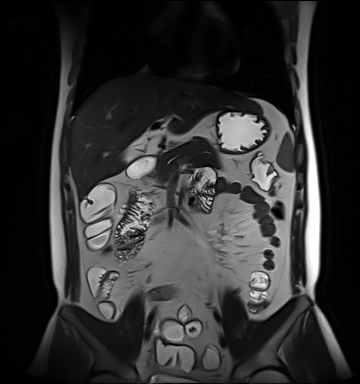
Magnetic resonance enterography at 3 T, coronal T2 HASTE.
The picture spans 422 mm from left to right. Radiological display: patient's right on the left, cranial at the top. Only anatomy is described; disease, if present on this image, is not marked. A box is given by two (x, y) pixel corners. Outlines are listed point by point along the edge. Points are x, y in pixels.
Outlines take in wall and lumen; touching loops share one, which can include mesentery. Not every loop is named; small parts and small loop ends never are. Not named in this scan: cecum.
The stomach lies in 2 separate regions: box (125, 155)-(157, 179); box (215, 110)-(271, 154).
The duodenum is seen at outline (205, 166) (209, 166) (215, 170) (216, 179) (215, 181) (206, 182) (201, 190) (194, 194) (191, 192) (193, 186) (191, 184) (191, 173) (194, 169).
Small intestine, 7 separate parts: box (85, 266)-(120, 321); box (113, 188)-(156, 261); box (146, 284)-(177, 301); outline (182, 305) (187, 305) (191, 309) (192, 317) (201, 321) (203, 325) (202, 331) (193, 338) (186, 336) (181, 343) (168, 342) (160, 335) (154, 333) (154, 327) (156, 323) (164, 318) (175, 318) (176, 313); outline (218, 177) (223, 177) (228, 182) (238, 182) (243, 187) (248, 185) (264, 198) (269, 205) (269, 214) (275, 224) (275, 235) (280, 240) (278, 247) (272, 246) (269, 238) (264, 237) (261, 234) (258, 222) (252, 217) (253, 205) (241, 200) (237, 193) (221, 192) (217, 194) (213, 199) (213, 206) (210, 212) (206, 214) (201, 210) (191, 207) (190, 200) (203, 190) (206, 183) (214, 183); box (248, 270)-(270, 302); box (263, 249)-(275, 270).
The ascending colon is seen at box (77, 181)-(116, 254).
The descending colon lies in 3 separate regions: box (247, 300)-(269, 312); box (249, 151)-(279, 196); box (271, 201)-(284, 219).
The sigmoid colon occupies box (153, 336)-(221, 372).